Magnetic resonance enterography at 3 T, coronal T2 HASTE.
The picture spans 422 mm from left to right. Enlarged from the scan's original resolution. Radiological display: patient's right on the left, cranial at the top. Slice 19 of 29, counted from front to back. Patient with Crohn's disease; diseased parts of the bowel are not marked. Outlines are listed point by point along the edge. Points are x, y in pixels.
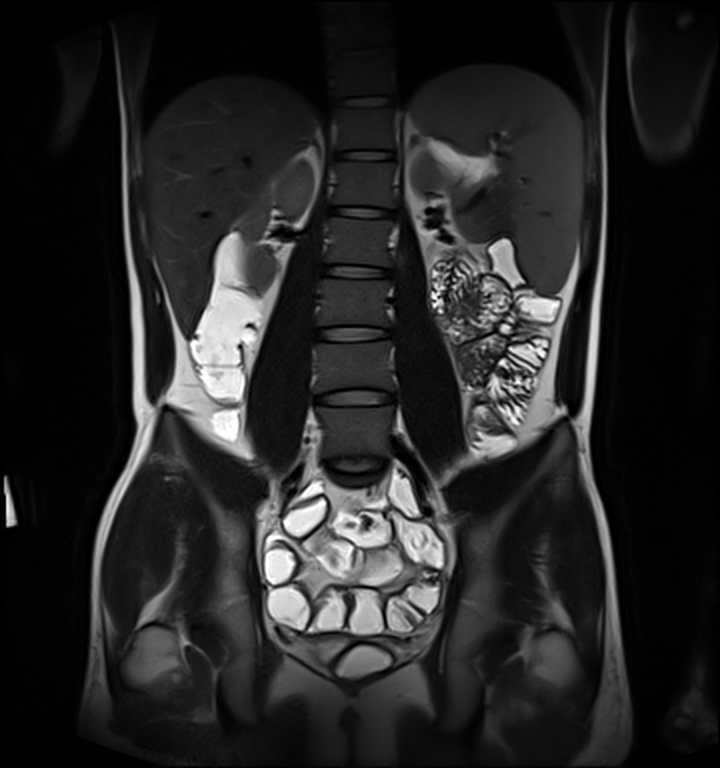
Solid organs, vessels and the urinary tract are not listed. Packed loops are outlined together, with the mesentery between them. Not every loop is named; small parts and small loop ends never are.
This slice shows the stomach on the left side, the small intestine (jejunum and ileum) on both sides, the ascending colon on the right side, the descending colon on the left side, the sigmoid colon on both sides and the rectum.
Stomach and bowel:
- Stomach: outline 430,136 441,138 466,154 491,156 493,173 475,185 454,179 428,153 424,142
- Small intestine (jejunum and ileum): outline 364,504 376,510 389,504 408,520 429,522 443,534 445,571 441,572 439,613 419,633 383,637 354,635 339,627 290,629 272,617 264,607 272,587 264,577 266,532 270,528 289,542 283,550 283,561 299,570 297,579 289,583 301,584 308,600 310,592 323,588 324,582 393,594 404,586 417,588 424,581 420,562 406,557 397,545 391,549 368,549 367,565 355,581 340,579 316,565 316,556 332,541 332,524 326,518 340,510 365,508; outline 450,252 469,252 510,292 518,284 529,284 538,294 559,296 565,302 555,323 545,328 549,361 535,390 529,423 523,429 508,425 506,416 494,405 487,381 470,383 458,371 440,320 430,309 432,262
- Ascending colon: outline 230,232 241,236 247,283 261,304 263,317 257,339 245,354 247,385 241,429 235,441 224,443 210,427 214,404 194,373 186,340 208,301 216,246
- Descending colon: outline 478,392 489,396 491,403 505,416 507,425 513,428 513,433 507,429 482,433 468,423 466,412 469,416 472,398; outline 500,236 507,236 515,242 521,273 529,283 518,283 508,289 490,273 484,250
- Sigmoid colon: outline 318,478 323,480 323,493 329,498 325,519 331,524 331,537 319,553 304,553 282,531 282,512 291,510 288,502; outline 392,548 423,572 423,581 417,587 400,583 379,591 366,591 358,578 368,565 368,550; outline 392,468 403,468 407,472 407,487 419,506 419,519 408,519 391,501 381,509 364,503 368,496 380,490 390,493; outline 468,424 482,434 494,430 515,432 517,445 507,455 478,459 468,449
- Rectum: outline 324,632 351,632 380,650 391,650 395,661 389,669 363,679 340,679 316,657 316,642